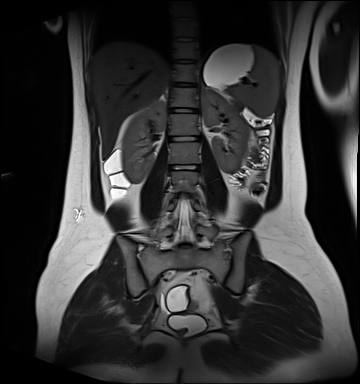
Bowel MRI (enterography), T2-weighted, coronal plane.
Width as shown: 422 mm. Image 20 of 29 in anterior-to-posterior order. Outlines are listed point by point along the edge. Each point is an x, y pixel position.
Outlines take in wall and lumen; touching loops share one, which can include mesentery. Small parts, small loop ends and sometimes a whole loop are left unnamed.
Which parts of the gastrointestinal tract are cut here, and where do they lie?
Stomach: outline 234,42 249,44 252,47 255,55 252,69 238,83 222,90 205,85 202,79 202,68 211,52 219,46.
The small bowel occupies outline 256,140 259,146 268,143 268,166 260,172 259,179 252,175 246,179 243,187 238,188 229,182 229,176 238,169 245,157 247,149 254,144.
The ascending colon is seen at outline 117,148 121,150 122,169 126,178 130,182 130,186 123,198 114,200 109,195 110,185 107,176 103,171 102,164.
The descending colon appears in 2 parts: outline 244,107 247,107 261,118 272,117 269,142 259,145 253,129 241,114 241,111; outline 266,168 264,180 266,182 266,186 264,191 259,195 251,195 249,192 250,185 254,182 262,180 260,175.
The sigmoid colon occupies outline 178,284 186,284 189,286 190,298 188,299 187,307 184,310 170,312 165,306 165,295 171,287.
The rectum occupies outline 189,299 198,305 197,308 192,311 203,316 208,326 204,331 198,334 190,337 183,337 169,328 166,320 171,313 184,311 188,307.